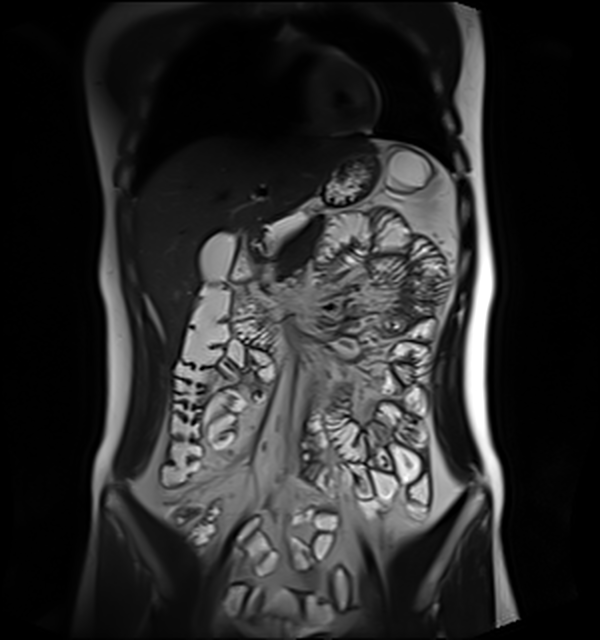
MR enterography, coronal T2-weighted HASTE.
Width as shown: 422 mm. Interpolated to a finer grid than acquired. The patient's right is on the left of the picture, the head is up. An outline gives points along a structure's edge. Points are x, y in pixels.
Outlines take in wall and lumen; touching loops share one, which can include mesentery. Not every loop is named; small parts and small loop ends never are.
This slice shows the stomach on both sides of the midline, the duodenum on the patient's right, the small intestine on both sides of the midline, the cecum on the patient's right, the ascending colon on the patient's right, the transverse colon on the patient's left and the sigmoid colon on the patient's left.
Stomach, 2 separate parts: outline (300, 208) (307, 210) (311, 219) (283, 246) (275, 259) (262, 263) (243, 247) (238, 247) (242, 234) (248, 228); outline (368, 148) (377, 152) (381, 164) (381, 173) (371, 193) (347, 207) (326, 207) (320, 192) (330, 170) (348, 156).
Duodenum: outline (238, 248) (243, 248) (254, 260) (263, 264) (261, 271) (251, 281) (239, 285) (228, 281) (228, 270).
The small intestine appears in 6 parts: outline (214, 500) (221, 506) (221, 513) (215, 522) (217, 531) (203, 547) (194, 547) (188, 541) (188, 532) (196, 518) (178, 525) (172, 519) (172, 512) (180, 506) (187, 506) (192, 512) (197, 512) (198, 508) (205, 510); outline (242, 298) (257, 300) (265, 317) (277, 330) (277, 349) (273, 356) (277, 364) (277, 379) (267, 386) (267, 397) (261, 403) (254, 403) (243, 385) (239, 388) (247, 398) (247, 407) (237, 416) (237, 437) (227, 449) (216, 451) (206, 439) (208, 418) (204, 415) (204, 408) (212, 391) (214, 370) (232, 337) (232, 304); outline (238, 580) (259, 586) (266, 592) (278, 588) (315, 592) (329, 600) (333, 621) (299, 639) (266, 637) (255, 619) (228, 617) (222, 609) (222, 598) (228, 584); outline (252, 514) (261, 516) (261, 529) (279, 554) (277, 567) (265, 577) (258, 577) (252, 571) (252, 562) (247, 557) (236, 559) (232, 555) (232, 532); outline (310, 506) (335, 510) (341, 523) (335, 532) (335, 541) (329, 553) (313, 569) (300, 573) (290, 565) (288, 540) (297, 536) (304, 542) (309, 542) (316, 528) (307, 521) (292, 525) (290, 520) (294, 514) (303, 512); outline (376, 206) (395, 208) (407, 220) (412, 232) (427, 236) (441, 250) (447, 260) (451, 287) (445, 303) (435, 314) (437, 329) (431, 342) (431, 371) (425, 386) (429, 405) (423, 416) (427, 447) (419, 450) (423, 467) (415, 479) (397, 490) (377, 517) (366, 519) (349, 487) (340, 487) (335, 495) (326, 495) (300, 479) (298, 444) (304, 420) (312, 412) (323, 412) (340, 388) (349, 388) (351, 415) (360, 424) (371, 420) (376, 404) (388, 397) (380, 391) (382, 372) (388, 361) (388, 350) (402, 338) (384, 337) (380, 328) (386, 312) (398, 299) (398, 290) (380, 287) (361, 263) (325, 285) (314, 285) (310, 281) (310, 264) (314, 261) (328, 218) (342, 210) (365, 212), not counting the area inside outline (326, 448) (333, 448) (339, 458) (337, 463) (326, 465) (320, 459) (320, 454).
Cecum: outline (166, 460) (176, 464) (191, 464) (193, 471) (185, 474) (183, 483) (166, 487) (160, 481) (160, 470) (166, 465).
The ascending colon is seen at outline (224, 280) (233, 290) (227, 320) (231, 337) (223, 357) (213, 368) (201, 416) (203, 457) (199, 460) (199, 467) (194, 467) (191, 463) (166, 459) (172, 366) (178, 359) (188, 318) (200, 299) (200, 288) (208, 282).
The transverse colon occupies outline (392, 146) (407, 146) (419, 150) (429, 158) (435, 168) (433, 179) (423, 189) (401, 201) (388, 197) (384, 189) (386, 158).
The sigmoid colon appears in 2 parts: outline (336, 564) (343, 564) (351, 574) (353, 601) (347, 613) (338, 613) (334, 609) (328, 593) (328, 572); outline (424, 468) (431, 470) (433, 503) (429, 513) (416, 521) (406, 511) (406, 486).